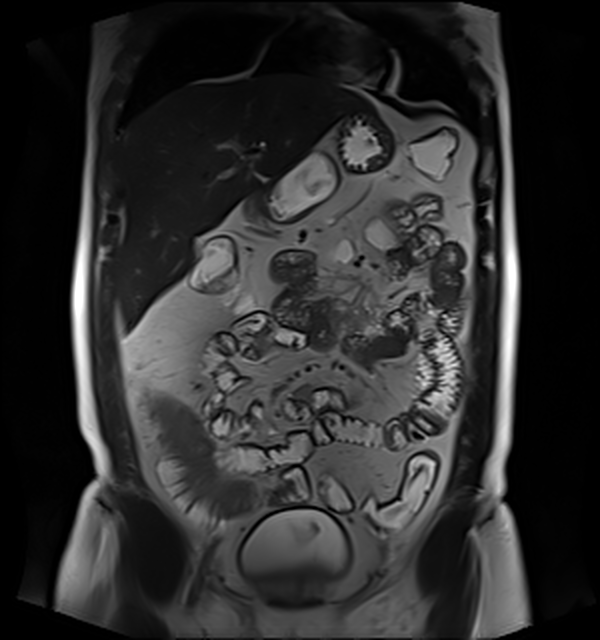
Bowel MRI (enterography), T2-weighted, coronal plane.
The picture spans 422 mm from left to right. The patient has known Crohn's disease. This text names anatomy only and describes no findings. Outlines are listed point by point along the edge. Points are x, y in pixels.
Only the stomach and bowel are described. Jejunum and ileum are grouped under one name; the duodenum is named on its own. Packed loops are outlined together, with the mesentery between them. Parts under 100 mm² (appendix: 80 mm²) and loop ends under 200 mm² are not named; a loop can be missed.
Seen on this image: the stomach on both sides, the small bowel on both sides, the ascending colon on the right side, the transverse colon on both sides and the sigmoid colon.
Gastrointestinal tract on this slice:
- Stomach: outline 366,110 379,114 395,140 393,159 383,169 356,175 344,171 340,165 341,183 337,191 295,223 274,223 258,215 258,202 248,201 252,196 312,150 325,152 337,160 336,136 342,120 354,112
- Small bowel: outline 418,194 437,194 443,200 443,217 435,225 445,232 446,240 459,242 467,254 463,268 465,313 463,327 455,338 463,358 465,383 447,429 441,435 414,441 399,451 362,447 343,441 322,445 303,464 311,482 309,501 297,505 274,505 270,503 270,494 278,485 275,471 240,475 257,486 261,503 239,515 220,517 215,527 194,525 188,521 154,473 154,466 162,456 176,454 162,445 154,420 140,405 140,396 144,392 155,392 195,410 202,421 200,408 216,389 210,374 202,369 202,350 216,332 229,330 238,316 250,310 270,311 274,298 284,289 283,283 272,281 268,271 270,258 278,250 303,248 315,254 317,295 329,298 333,304 331,325 338,340 348,331 348,316 354,310 367,310 379,316 397,308 408,294 427,292 430,280 425,267 414,267 401,279 390,277 386,267 386,250 396,243 396,232 388,221 388,208 394,202 409,202, minus the area inside outline 422,316 433,318 435,325 433,327 418,327 418,320 and outline 410,342 419,344 419,351 413,358 413,383 417,395 405,411 383,423 348,415 348,398 333,385 313,389 300,387 286,395 279,404 281,415 299,426 286,431 281,443 260,445 253,441 236,441 227,447 214,447 212,436 216,440 245,440 264,417 264,404 259,399 252,399 243,413 236,413 226,405 228,396 250,383 250,378 240,373 232,363 234,356 246,362 259,362 274,346 294,352 306,348 325,352 339,344 344,356 364,370 371,370 378,360 405,356
- Ascending colon: outline 216,232 223,232 237,242 237,281 223,293 196,293 186,285 184,274 190,273 188,270 196,261 200,242
- Transverse colon: outline 234,284 255,294 257,298 255,307 243,315 230,315 224,309 222,296; outline 344,238 355,244 355,257 349,263 338,263 334,259 334,248; outline 372,218 387,218 395,232 395,243 385,251 372,247 364,239 364,226; outline 440,126 451,126 457,130 459,147 445,179 432,181 410,163 408,144
- Sigmoid colon: outline 418,450 437,452 441,467 423,509 405,529 382,537 362,517 357,507 347,515 340,515 322,503 318,495 318,480 324,474 331,474 343,482 356,506 368,494 373,494 380,502 393,498 402,479 404,462